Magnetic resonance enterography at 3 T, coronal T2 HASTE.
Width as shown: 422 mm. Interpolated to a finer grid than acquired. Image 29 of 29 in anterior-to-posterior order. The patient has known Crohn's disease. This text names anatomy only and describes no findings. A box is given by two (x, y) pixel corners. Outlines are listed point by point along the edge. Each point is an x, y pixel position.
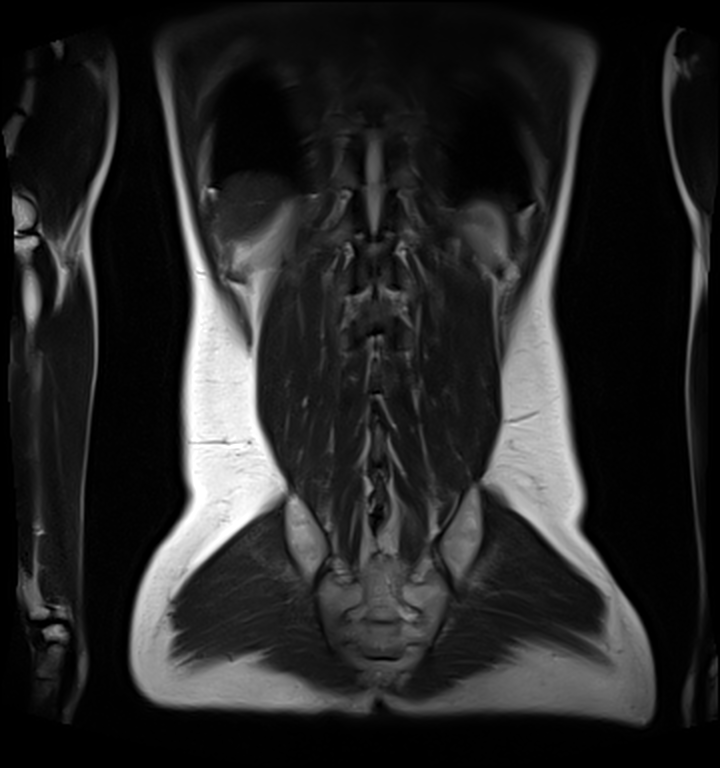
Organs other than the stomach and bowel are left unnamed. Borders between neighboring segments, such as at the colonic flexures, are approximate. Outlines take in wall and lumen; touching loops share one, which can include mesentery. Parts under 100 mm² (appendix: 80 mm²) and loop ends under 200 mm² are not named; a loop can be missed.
This image shows no part of the stomach, small intestine, colon or rectum.